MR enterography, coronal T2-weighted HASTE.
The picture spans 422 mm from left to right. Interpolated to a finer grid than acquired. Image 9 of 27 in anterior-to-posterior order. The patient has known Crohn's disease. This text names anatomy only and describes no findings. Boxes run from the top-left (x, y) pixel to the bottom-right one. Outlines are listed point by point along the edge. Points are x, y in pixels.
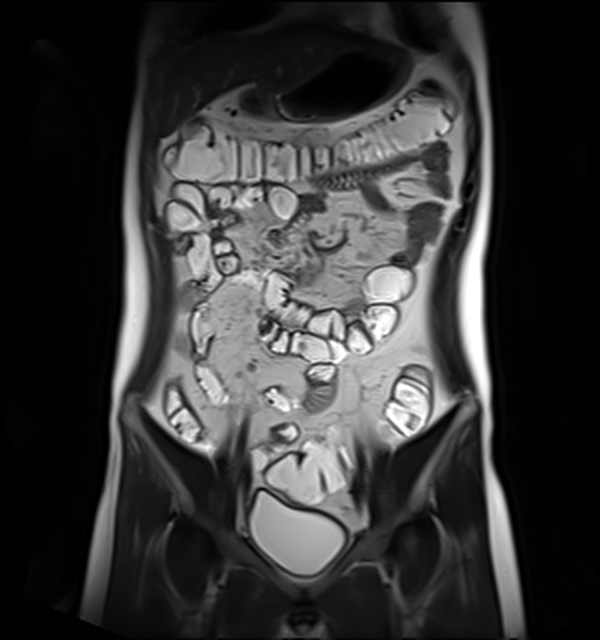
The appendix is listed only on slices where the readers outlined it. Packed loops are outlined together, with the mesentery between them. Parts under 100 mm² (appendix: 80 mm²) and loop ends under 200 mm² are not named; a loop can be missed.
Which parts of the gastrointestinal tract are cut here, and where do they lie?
Seen on this image: the stomach on both sides of the midline, the small intestine (jejunum and ileum) on both sides of the midline, the transverse colon on both sides of the midline, the descending colon on the patient's left and the sigmoid colon.
Stomach: outline 366,38 397,44 405,48 413,60 407,83 383,105 335,123 268,121 250,115 240,107 240,94 244,90 261,88 275,92 297,84 323,68 342,50.
The small intestine (jejunum and ileum) appears in 3 parts: outline 436,140 443,140 449,148 447,175 451,182 451,195 443,202 441,229 435,241 423,248 415,264 415,289 407,299 399,302 401,319 395,331 380,341 371,353 350,355 337,366 337,399 333,405 323,411 306,411 303,405 291,411 278,411 264,401 262,392 270,386 277,386 290,400 303,400 310,387 306,379 308,362 293,355 272,355 266,349 258,339 256,329 260,316 266,311 262,305 262,292 249,283 230,281 227,277 207,298 205,319 213,330 213,341 205,363 219,374 227,395 235,396 239,401 212,405 194,379 194,364 178,351 180,336 188,333 190,312 176,311 174,290 183,288 194,276 186,258 174,253 168,237 164,204 170,199 170,186 176,180 193,182 204,190 218,184 285,184 300,194 313,192 310,180 318,176 356,166 379,166 394,156 415,154, minus the area inside outline 416,162 425,170 425,183 433,199 418,201 405,212 405,247 396,251 387,263 372,267 363,276 361,297 350,299 345,309 318,309 292,297 296,286 307,284 322,269 317,261 308,261 299,271 279,267 260,271 255,267 244,267 236,244 226,235 228,228 242,221 240,212 263,202 283,222 281,227 270,227 263,237 270,246 283,248 316,214 323,214 328,209 326,198 330,192 352,190 357,190 376,214 393,222 400,214 392,211 394,208 378,182 382,176 403,172; outline 174,380 183,382 183,393 201,420 205,437 215,446 213,453 204,453 195,445 184,441 168,423 164,413 164,388 168,382; outline 282,422 295,422 301,430 299,437 286,445 261,469 254,469 248,455 250,448 269,442 272,426.
The transverse colon is seen at outline 424,78 435,78 455,98 457,115 451,129 419,151 394,155 379,165 346,167 313,179 296,179 289,183 204,185 172,177 162,161 164,148 178,137 180,128 194,118 203,118 218,138 289,140 314,146 333,144 342,136 387,116 396,102.
The descending colon occupies outline 404,362 421,362 427,366 435,384 433,397 424,397 398,381 400,366.
The sigmoid colon appears in 2 parts: box (262, 422) to (353, 507); box (378, 380) to (433, 437).